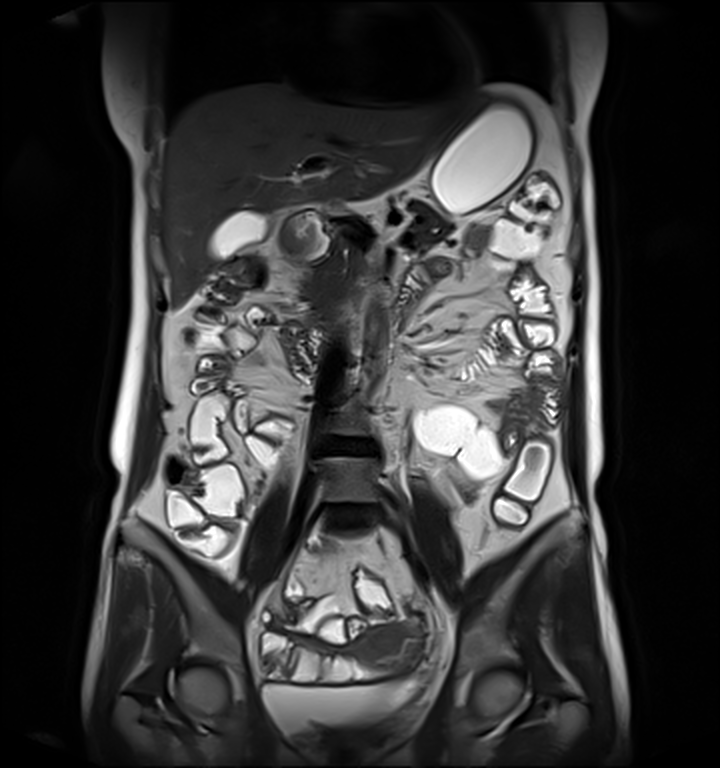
Coronal T2-weighted MRI of the abdomen and pelvis (MR enterography).
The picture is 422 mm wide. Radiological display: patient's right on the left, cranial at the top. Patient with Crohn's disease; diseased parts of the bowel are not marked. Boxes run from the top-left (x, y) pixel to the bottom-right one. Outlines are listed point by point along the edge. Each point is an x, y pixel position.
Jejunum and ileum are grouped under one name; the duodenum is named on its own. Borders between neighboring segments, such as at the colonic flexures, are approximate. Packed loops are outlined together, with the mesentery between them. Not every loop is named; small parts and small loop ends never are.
The slice passes through the stomach on both sides of the midline, the duodenum on both sides of the midline, the small intestine on both sides of the midline, the cecum to the right of the midline, the ascending colon to the right of the midline, the transverse colon on both sides of the midline, the descending colon to the left of the midline and the sigmoid colon.
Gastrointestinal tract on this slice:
- Stomach: box (276, 206) to (331, 265); box (428, 96) to (537, 217)
- Duodenum: box (302, 324) to (331, 359); outline 414,258 423,260 423,267 433,278 433,285 405,318 390,353 388,306 396,295 402,272
- Small intestine: outline 166,490 183,492 200,510 220,520 231,518 246,500 253,504 249,523 237,540 235,555 225,565 180,545 164,517; outline 250,304 263,304 280,320 301,324 301,347 315,371 309,383 292,377 276,328 266,327 257,347 233,366 231,377 247,388 254,420 268,412 285,414 295,422 293,435 281,446 275,467 262,469 234,428 224,423 223,439 229,444 231,461 200,471 190,457 186,437 186,420 194,405 188,386 198,357 192,347 198,336 190,328 198,322 223,328 230,321 228,316 237,316; outline 290,572 301,580 305,593 312,598 333,594 346,614 359,612 387,620 372,625 341,648 375,670 371,681 337,687 294,685 272,681 264,673 258,655 258,636 264,629 260,614 267,608 278,618 284,615 282,586; box (424, 256) to (451, 281); outline 526,262 531,262 549,284 557,314 555,349 561,358 561,417 557,427 524,439 513,455 504,457 496,437 498,416 486,404 521,388 524,380 520,372 492,367 471,381 460,381 456,372 474,355 486,324 494,316 516,313 506,295 506,282; box (456, 486) to (477, 505); box (462, 224) to (485, 257)
- Cecum: outline 226,462 235,462 241,470 247,484 247,495 243,505 231,517 220,519 200,509 180,490 190,496 199,494 202,476 196,466 203,472
- Ascending colon: outline 168,454 181,454 195,466 201,476 199,493 190,495 164,483 162,470; box (188, 304) to (229, 327); box (202, 278) to (241, 307)
- Transverse colon: box (224, 254) to (267, 295); box (488, 170) to (563, 275)
- Descending colon: outline 532,436 547,436 555,446 555,459 543,495 530,511 515,497 494,492 524,440
- Sigmoid colon: box (350, 564) to (395, 619); box (410, 404) to (503, 483); outline 496,492 527,506 531,519 523,529 500,529 494,523 490,515 490,498